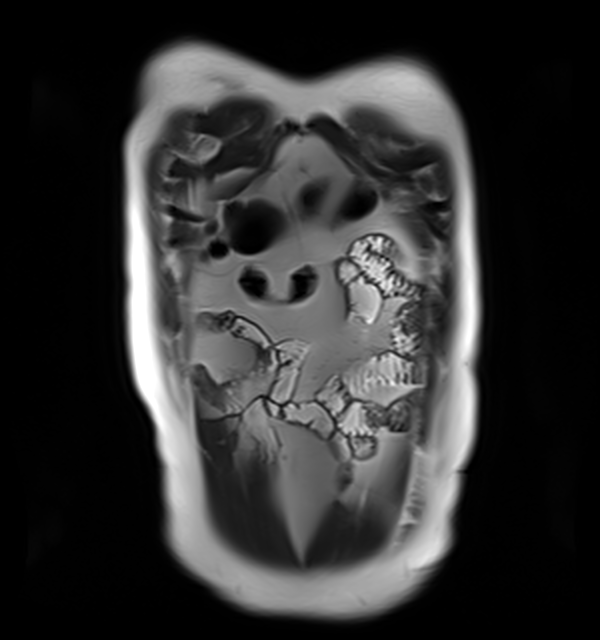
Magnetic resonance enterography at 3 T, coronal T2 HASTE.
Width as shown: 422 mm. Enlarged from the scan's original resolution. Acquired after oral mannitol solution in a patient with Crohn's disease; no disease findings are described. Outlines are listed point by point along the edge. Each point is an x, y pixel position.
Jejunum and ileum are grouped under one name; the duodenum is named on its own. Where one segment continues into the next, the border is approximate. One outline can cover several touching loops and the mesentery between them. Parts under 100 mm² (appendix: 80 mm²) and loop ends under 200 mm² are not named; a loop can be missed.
Small intestine, 2 separate parts: outline 372,232 393,238 393,265 406,278 429,288 425,304 425,397 413,416 411,427 401,433 380,427 375,432 375,455 351,462 349,485 343,493 338,491 336,483 336,468 340,464 330,453 328,444 305,427 281,419 271,420 281,444 277,452 277,469 273,473 264,473 256,467 256,444 245,431 239,434 233,450 233,467 224,471 200,443 202,418 213,416 214,412 206,409 196,397 190,372 196,364 203,364 216,382 247,376 256,361 256,346 243,337 234,337 229,331 210,331 198,325 198,316 202,312 219,314 231,310 261,326 272,342 286,338 307,342 309,353 303,360 293,399 296,402 311,400 332,374 343,374 354,358 367,360 392,345 390,324 404,298 384,299 379,315 371,325 348,321 344,288 334,275 334,260 346,253 352,240, minus the area inside outline 264,376 271,376 271,383 269,384 267,391 265,393 258,393 249,399 244,399 244,396 242,395 242,380 245,380 246,378 263,378 and outline 398,386 411,386 411,389 398,395 387,405 364,399 366,394 376,388; outline 250,262 269,278 267,289 278,300 286,297 288,276 304,264 311,264 317,270 319,285 307,299 299,303 260,303 248,297 238,285 242,268.
The transverse colon lies in 3 separate regions: outline 254,198 263,198 283,212 283,235 263,253 246,257 232,251 223,259 208,259 200,263 198,252 210,239 204,235 206,222 217,220 221,232 224,229 224,204 230,200 247,202; outline 318,178 329,180 327,199 319,215 302,219 296,211 296,196 304,184; outline 354,180 363,180 378,192 387,188 391,192 391,199 386,201 380,195 377,207 367,217 339,227 330,227 330,218 342,194.